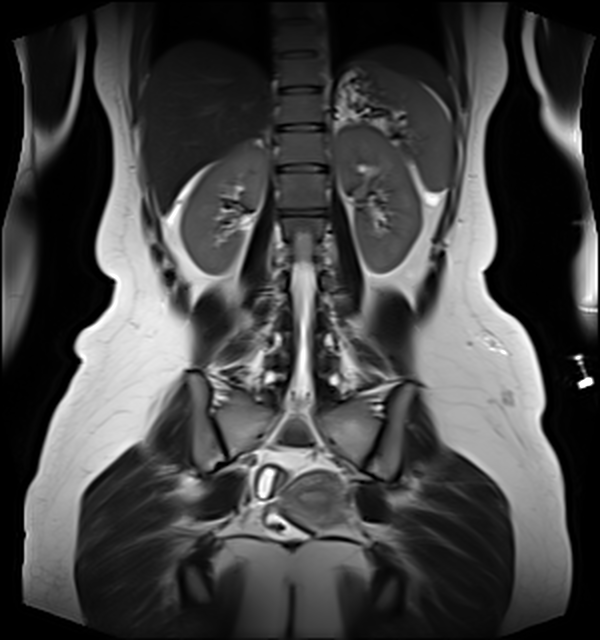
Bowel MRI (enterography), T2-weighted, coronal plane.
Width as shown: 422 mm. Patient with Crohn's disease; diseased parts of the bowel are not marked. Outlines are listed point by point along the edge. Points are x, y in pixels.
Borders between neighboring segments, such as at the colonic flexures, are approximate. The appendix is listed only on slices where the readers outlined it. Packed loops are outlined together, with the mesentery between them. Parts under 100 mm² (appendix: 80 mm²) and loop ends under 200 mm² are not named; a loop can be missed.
Seen on this image: the stomach on the patient's left, the sigmoid colon and the rectum.
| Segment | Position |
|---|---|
| stomach | outline 352,64 357,64 375,78 389,110 387,115 351,121 330,119 332,102 328,99 328,92 338,74 |
| sigmoid colon | outline 264,464 277,464 287,472 287,481 279,493 267,501 258,499 254,493 254,474 |
| rectum | outline 270,504 283,510 286,518 313,530 315,537 291,541 266,537 262,514 |